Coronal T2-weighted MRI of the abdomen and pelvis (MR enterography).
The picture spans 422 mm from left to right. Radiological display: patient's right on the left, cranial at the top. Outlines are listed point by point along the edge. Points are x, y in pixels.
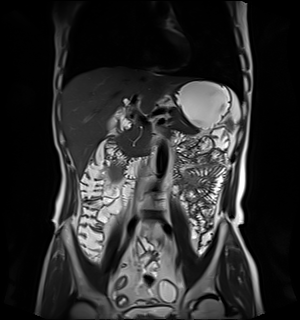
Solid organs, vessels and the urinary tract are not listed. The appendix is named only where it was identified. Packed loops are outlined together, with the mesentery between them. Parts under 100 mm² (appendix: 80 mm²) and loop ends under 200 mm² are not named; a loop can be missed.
Seen on this image: the stomach to the left of the midline, the duodenum on both sides of the midline, the small bowel on both sides of the midline, the cecum to the right of the midline, the ascending colon to the right of the midline, the transverse colon to the right of the midline, the descending colon to the left of the midline and the sigmoid colon.
The stomach is seen at outline 194,79 204,79 224,85 231,95 231,105 228,112 219,123 208,129 202,129 191,124 173,99 173,94 179,86.
The duodenum appears in 3 parts: outline 107,138 113,138 117,145 129,157 143,156 152,152 150,163 148,165 142,165 139,168 137,180 126,179 123,174 123,167 120,164 115,162 110,164 110,162 105,159 104,141; outline 122,116 129,119 132,122 132,126 128,130 119,132 116,129 116,123; outline 173,130 177,130 183,135 180,141 174,145 174,150 172,149 170,143.
The small bowel lies in 5 separate regions: outline 126,180 135,181 133,198 126,208 122,209 115,215 112,215 103,225 96,218 98,208 89,208 81,205 81,203 83,203 85,200 90,201 101,198 104,191 107,194 112,194 115,188 120,188; outline 123,275 127,277 128,281 122,288 118,290 117,294 123,294 125,296 126,295 128,298 128,303 124,307 118,307 115,301 111,298 111,288 115,283 115,281; outline 148,289 150,289 153,292 154,298 159,300 158,302 156,303 152,302 150,304 149,303 148,304 137,304 136,305 131,304 132,303 135,303 138,299 146,300 148,302 152,298 147,292; outline 141,237 145,237 160,253 159,267 157,269 157,274 154,277 155,278 148,272 145,273 147,272 144,270 144,267 139,260 136,242; outline 183,134 209,136 213,147 224,154 224,164 227,170 226,177 217,197 211,221 207,225 207,228 196,238 191,237 192,225 189,221 186,210 181,205 180,200 172,194 173,167 176,160 175,145 178,144 184,137.
The cecum is seen at outline 78,240 84,244 102,245 102,249 98,256 91,257 82,248.
Ascending colon, 2 separate parts: outline 81,206 89,209 98,209 95,218 103,226 103,241 101,243 84,243 77,237 76,227; outline 91,161 104,167 102,177 104,181 103,191 99,198 90,200 85,199 81,202 79,181 86,166.
The transverse colon occupies outline 102,141 103,141 103,152 105,160 104,166 100,163 95,163 92,160 90,161 93,157 93,154 96,150 97,146.
Descending colon, 2 separate parts: outline 212,221 211,238 208,242 204,242 199,239 200,235 208,228 208,225; outline 218,126 223,126 228,132 229,136 229,145 227,148 227,167 225,164 225,154 219,149 214,147 212,138 210,137 210,130.
The sigmoid colon lies in 3 separate regions: outline 144,274 149,274 155,279 155,283 152,287 148,287 145,284 143,277; outline 162,279 171,281 177,287 178,293 175,302 168,303 159,298 157,294 157,285; outline 199,240 204,243 207,243 206,249 201,254 199,254 197,251.